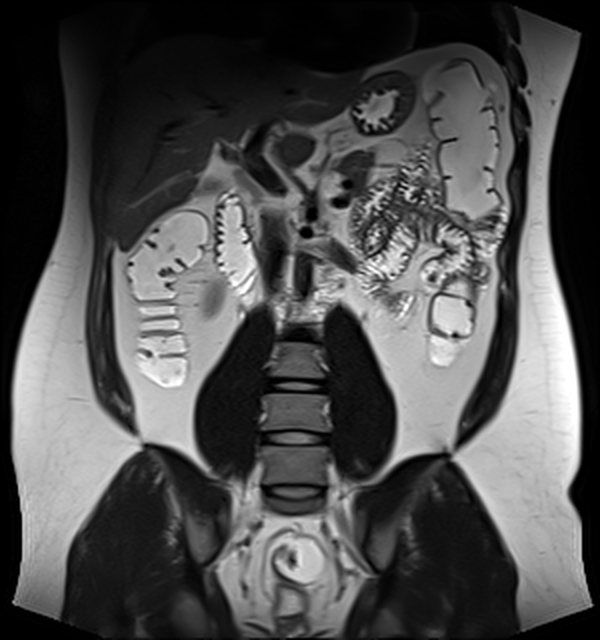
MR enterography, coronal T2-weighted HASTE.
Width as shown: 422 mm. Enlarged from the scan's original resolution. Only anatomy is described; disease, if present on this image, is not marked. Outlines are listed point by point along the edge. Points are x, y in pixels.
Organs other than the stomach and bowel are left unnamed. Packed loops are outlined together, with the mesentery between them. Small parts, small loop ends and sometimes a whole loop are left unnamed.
Seen on this image: the stomach on the left side, the duodenum on the right side, the small intestine on the left side, the ascending colon on the right side, the transverse colon on the left side, the descending colon on the left side, the sigmoid colon and the rectum.
The stomach is seen at outline (386, 70) (401, 70) (413, 78) (417, 88) (415, 107) (391, 133) (362, 135) (356, 131) (350, 117) (352, 98) (366, 78).
The duodenum occupies outline (226, 190) (235, 190) (241, 196) (247, 227) (255, 242) (257, 277) (245, 299) (228, 287) (214, 263) (214, 206) (216, 198).
The small intestine appears in 2 parts: outline (424, 144) (431, 148) (431, 171) (441, 182) (443, 207) (456, 222) (468, 228) (491, 226) (498, 220) (505, 224) (501, 245) (489, 262) (489, 281) (485, 287) (478, 287) (469, 275) (456, 273) (450, 275) (439, 289) (428, 289) (420, 281) (418, 272) (422, 262) (439, 254) (440, 248) (429, 241) (420, 241) (407, 269) (395, 281) (388, 281) (379, 293) (366, 295) (356, 281) (360, 262) (352, 249) (348, 231) (350, 210) (356, 198) (376, 178); outline (400, 292) (415, 294) (415, 303) (403, 319) (396, 319) (390, 308) (396, 294).
The ascending colon occupies outline (178, 208) (195, 208) (203, 212) (209, 220) (209, 239) (203, 257) (173, 282) (173, 301) (187, 342) (189, 371) (183, 385) (162, 389) (148, 381) (134, 361) (140, 314) (124, 268) (128, 256) (138, 247) (146, 232).
The transverse colon is seen at outline (450, 58) (469, 58) (477, 66) (485, 85) (491, 90) (489, 107) (478, 109) (461, 95) (438, 97) (424, 105) (420, 95) (420, 78) (424, 70) (434, 62).
The descending colon lies in 2 separate regions: outline (446, 96) (461, 96) (478, 110) (490, 106) (495, 110) (501, 138) (495, 166) (495, 189) (503, 203) (497, 221) (491, 225) (470, 227) (444, 207) (442, 178) (436, 165) (438, 140) (430, 133) (426, 106); outline (456, 274) (469, 276) (477, 286) (475, 329) (453, 363) (438, 367) (428, 359) (426, 310) (430, 298) (450, 276).
Sigmoid colon: outline (294, 534) (313, 536) (325, 550) (325, 569) (321, 577) (311, 585) (300, 585) (288, 575) (294, 562) (282, 546).
The rectum is seen at outline (280, 546) (285, 548) (287, 557) (293, 562) (287, 575) (301, 586) (309, 598) (309, 607) (305, 614) (309, 631) (305, 639) (284, 639) (278, 633) (272, 617) (274, 590) (280, 581) (272, 569) (272, 554).